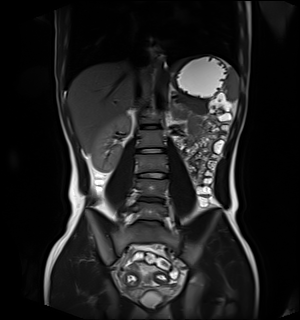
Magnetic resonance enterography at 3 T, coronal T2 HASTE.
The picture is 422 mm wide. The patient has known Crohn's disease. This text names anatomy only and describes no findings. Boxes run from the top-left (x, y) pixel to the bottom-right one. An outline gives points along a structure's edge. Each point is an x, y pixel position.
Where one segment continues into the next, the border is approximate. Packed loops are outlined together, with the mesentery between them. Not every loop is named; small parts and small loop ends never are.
Stomach: box (174, 55) to (227, 99).
The small intestine (jejunum and ileum) lies in 3 separate regions: box (125, 272) to (139, 287); box (153, 271) to (169, 285); outline 192,116 199,117 202,123 208,118 218,126 217,136 209,145 210,154 205,164 203,177 199,182 194,181 189,172 188,164 183,159 181,152 176,145 176,141 180,137 184,135 190,135 188,132 188,122.
The ascending colon lies at box (94, 170) to (104, 194).
The descending colon lies at outline 221,91 225,94 226,98 232,104 232,118 228,123 229,130 213,171 211,184 212,198 207,206 202,207 198,203 195,189 204,177 206,164 211,154 211,144 218,136 220,125 218,121 210,116 207,105 208,102.
The sigmoid colon is seen at outline 136,250 154,251 167,259 170,263 175,264 178,267 178,278 175,281 176,284 175,285 168,281 170,276 154,264 147,264 146,262 131,262 128,265 124,266 124,262.
The rectum occupies box (138, 289) to (164, 309).